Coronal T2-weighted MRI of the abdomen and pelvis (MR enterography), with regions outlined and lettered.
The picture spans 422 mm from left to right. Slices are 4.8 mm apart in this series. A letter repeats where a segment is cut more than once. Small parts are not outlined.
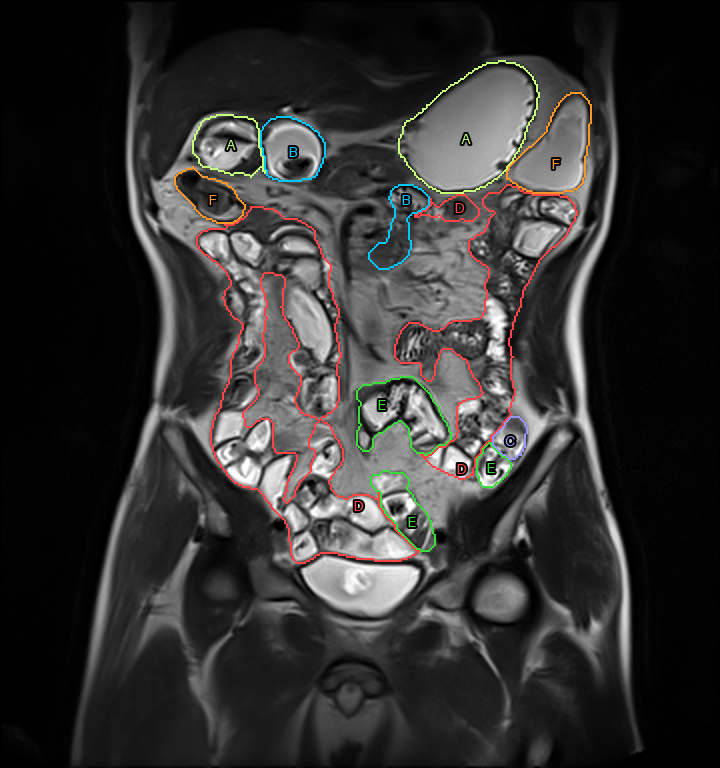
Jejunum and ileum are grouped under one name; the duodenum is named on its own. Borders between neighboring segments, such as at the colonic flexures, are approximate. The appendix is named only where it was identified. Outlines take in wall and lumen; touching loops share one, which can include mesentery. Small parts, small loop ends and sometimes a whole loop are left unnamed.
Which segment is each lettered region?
A: stomach
B: duodenum
C: descending colon
D: small intestine
E: sigmoid colon
F: transverse colon